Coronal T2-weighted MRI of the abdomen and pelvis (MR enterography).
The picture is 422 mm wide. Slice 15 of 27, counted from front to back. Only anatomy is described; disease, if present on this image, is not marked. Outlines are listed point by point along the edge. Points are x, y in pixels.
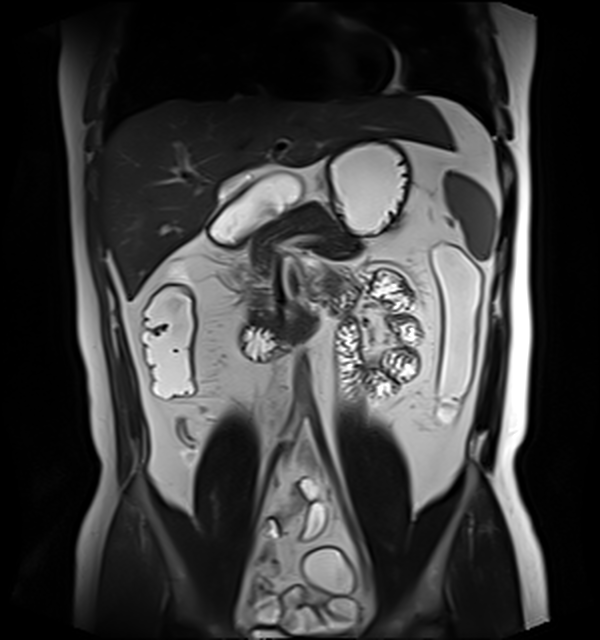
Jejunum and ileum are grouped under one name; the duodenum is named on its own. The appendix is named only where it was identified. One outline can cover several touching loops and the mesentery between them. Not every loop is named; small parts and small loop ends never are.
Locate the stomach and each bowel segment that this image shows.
Seen on this image: the stomach on both sides, the duodenum, the small bowel on both sides, the appendix on the right side, the ascending colon on the right side, the descending colon on the left side and the sigmoid colon.
The stomach appears in 2 parts: outline 274,170 297,174 305,186 303,197 260,227 239,249 214,245 206,235 206,224 244,184; outline 370,138 399,144 411,162 413,175 409,197 389,229 375,237 360,237 354,235 334,213 328,199 324,166 328,158 344,146.
The duodenum appears in 2 parts: outline 314,318 317,320 317,329 311,335 298,339 289,351 267,363 250,361 238,349 238,330 250,320 271,326 278,334 285,334 290,326; outline 332,266 347,268 347,273 343,287 333,298 331,307 328,307 318,299 314,276 322,268.
The small bowel lies in 2 separate regions: outline 302,476 309,476 319,484 319,499 327,508 327,525 313,541 300,541 298,534 304,525 306,506 291,516 283,528 283,535 275,540 275,557 281,562 281,569 271,576 273,587 276,592 281,592 292,584 301,584 307,590 307,601 316,606 330,598 351,596 359,602 361,613 351,627 294,635 279,625 262,625 257,621 248,625 242,619 242,608 254,576 264,569 263,565 252,565 268,539 262,533 262,524 290,499 290,484; outline 372,262 405,274 415,290 413,313 425,332 417,346 421,358 419,375 406,383 395,397 377,403 368,401 363,395 353,399 342,395 334,359 334,332 340,316 330,309 344,287 348,270 357,270, excluding the area inside outline 362,296 377,300 387,310 385,325 399,342 397,347 384,351 377,359 368,359 364,355 362,328 356,316 352,315 354,306.
The appendix is seen at outline 178,416 185,418 185,429 192,438 195,438 197,442 195,447 186,447 174,435 174,426.
The ascending colon occupies outline 172,256 183,256 183,267 195,292 197,393 189,397 160,399 150,393 148,368 142,357 142,308 148,298 166,283 164,270 174,261.
Descending colon: outline 438,240 461,246 485,274 475,375 465,405 451,425 444,425 434,417 434,410 438,407 436,370 440,351 440,296 428,252.
The sigmoid colon lies at outline 316,546 337,546 347,554 357,574 357,587 351,595 330,597 306,583 300,573 300,558.